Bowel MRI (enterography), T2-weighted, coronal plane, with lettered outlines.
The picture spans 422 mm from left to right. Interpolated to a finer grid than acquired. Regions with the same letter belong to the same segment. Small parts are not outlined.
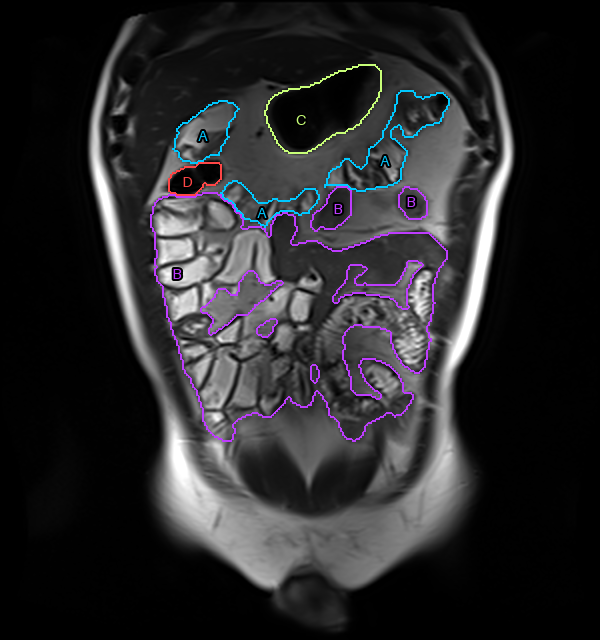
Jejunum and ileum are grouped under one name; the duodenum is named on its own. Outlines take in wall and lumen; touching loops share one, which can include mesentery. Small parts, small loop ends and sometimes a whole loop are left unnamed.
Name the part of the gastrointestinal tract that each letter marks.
A: transverse colon
B: small intestine
C: stomach
D: ascending colon